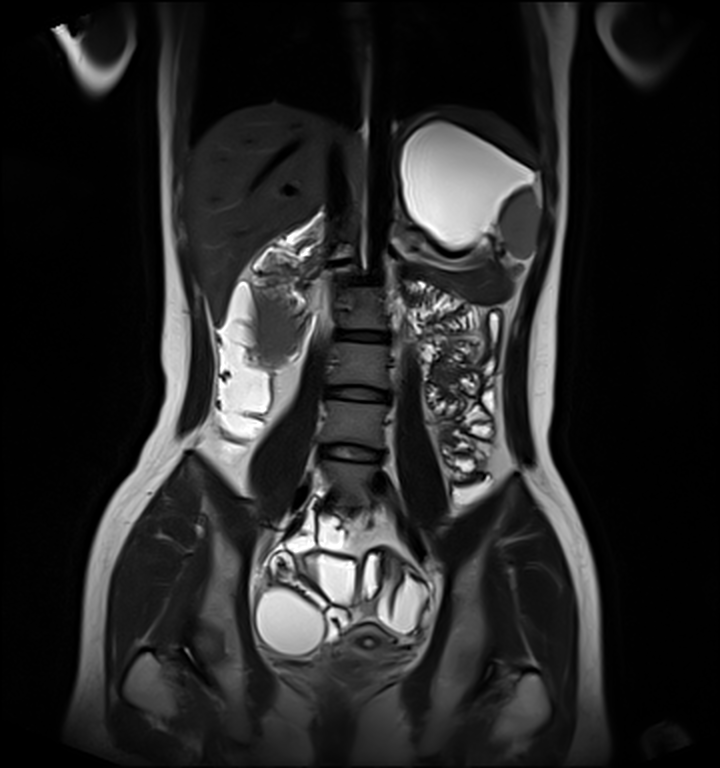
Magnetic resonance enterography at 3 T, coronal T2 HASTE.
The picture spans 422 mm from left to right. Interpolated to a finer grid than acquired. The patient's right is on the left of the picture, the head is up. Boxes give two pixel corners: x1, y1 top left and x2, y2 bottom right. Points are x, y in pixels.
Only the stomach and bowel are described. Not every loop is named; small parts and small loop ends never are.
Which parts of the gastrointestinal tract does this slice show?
The slice passes through the stomach on the left side, the duodenum on both sides, the jejunum/ileum on both sides, the ascending colon on the right side, the transverse colon on both sides and the sigmoid colon.
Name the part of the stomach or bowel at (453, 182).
Stomach.
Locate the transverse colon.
Box x1=224 y1=280 x2=259 y2=323; box x1=480 y1=308 x2=503 y2=385.
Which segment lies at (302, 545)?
Jejunum/ileum.
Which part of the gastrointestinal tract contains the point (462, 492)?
Sigmoid colon.
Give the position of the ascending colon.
Box x1=214 y1=320 x2=273 y2=449.
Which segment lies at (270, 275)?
Duodenum.